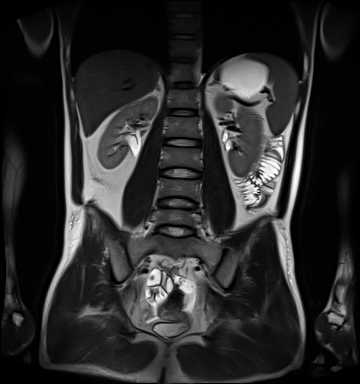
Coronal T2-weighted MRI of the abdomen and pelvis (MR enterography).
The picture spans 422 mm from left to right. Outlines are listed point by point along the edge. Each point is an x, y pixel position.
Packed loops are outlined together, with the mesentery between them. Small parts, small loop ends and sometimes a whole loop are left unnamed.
Seen on this image: the stomach on the patient's left, the small bowel on both sides of the midline, the descending colon on the patient's left, the sigmoid colon and the rectum.
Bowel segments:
- Stomach: outline (238, 54) (245, 54) (250, 58) (259, 60) (269, 68) (268, 85) (249, 100) (243, 100) (231, 94) (219, 82) (219, 66) (226, 59)
- Small bowel: outline (175, 267) (178, 268) (180, 275) (192, 280) (196, 285) (196, 295) (193, 304) (186, 302) (184, 292) (175, 285) (160, 305) (151, 306) (144, 294) (146, 278) (149, 272) (153, 268) (160, 268) (171, 276) (172, 270); outline (263, 157) (278, 160) (281, 164) (280, 172) (270, 185) (266, 185) (261, 189) (258, 202) (244, 203) (241, 190) (236, 185) (235, 180) (245, 177) (250, 171) (254, 170)
- Descending colon: outline (264, 192) (269, 192) (270, 193) (269, 198) (266, 204) (263, 207) (259, 208) (252, 212) (247, 212) (245, 210) (245, 206) (246, 205) (254, 206) (258, 204) (263, 198) (263, 193); outline (279, 135) (283, 137) (284, 143) (284, 157) (282, 163) (278, 159) (274, 159) (263, 152) (268, 140)
- Sigmoid colon: outline (161, 259) (167, 260) (174, 266) (171, 270) (171, 275) (159, 266) (158, 262)
- Rectum: outline (175, 286) (178, 287) (179, 291) (183, 295) (182, 310) (188, 315) (191, 326) (178, 336) (163, 338) (152, 330) (152, 326) (154, 323) (162, 320) (157, 314) (157, 309) (166, 303) (167, 296) (172, 292)